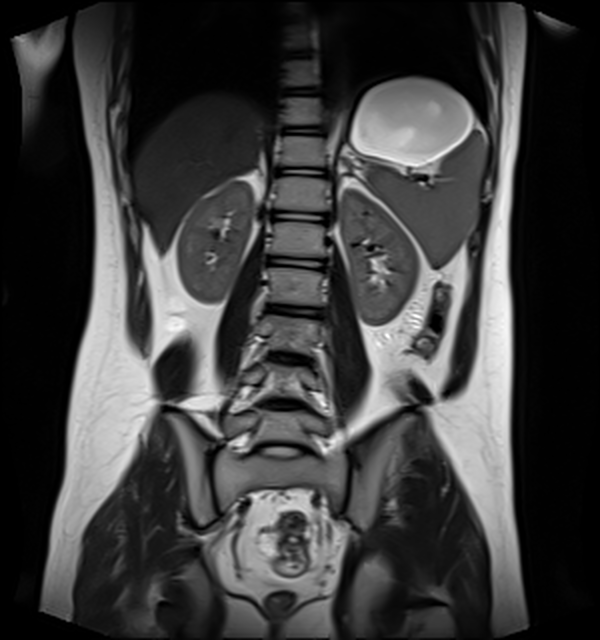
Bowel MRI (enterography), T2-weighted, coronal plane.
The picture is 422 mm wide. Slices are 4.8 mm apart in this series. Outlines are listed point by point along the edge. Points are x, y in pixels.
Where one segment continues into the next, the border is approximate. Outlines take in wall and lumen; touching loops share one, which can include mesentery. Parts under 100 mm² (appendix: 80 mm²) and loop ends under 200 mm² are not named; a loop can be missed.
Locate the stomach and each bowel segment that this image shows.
Seen on this image: the stomach on the patient's left, the small intestine on the patient's left, the descending colon on the patient's left, the sigmoid colon and the rectum.
Stomach: outline 398,76 427,76 453,86 469,100 477,118 475,131 455,151 423,169 408,169 364,157 350,147 346,137 350,114 362,92 382,80.
Small intestine: outline 412,302 417,302 421,306 419,310 421,323 411,331 406,331 401,337 392,335 383,345 380,345 374,334 389,332 394,326 401,324 406,308.
The descending colon is seen at outline 436,280 443,280 451,286 451,307 441,345 433,361 428,363 408,350 412,338 424,325 430,288.
The sigmoid colon is seen at outline 288,510 299,510 307,516 313,530 311,541 307,547 288,547 279,555 266,555 258,545 258,532 260,528 273,526 278,516.
The rectum lies in 2 separate regions: outline 274,590 291,590 297,594 297,601 283,617 272,617 264,607 264,596; outline 300,546 305,546 309,552 309,569 297,577 278,575 272,569 272,560 284,550.